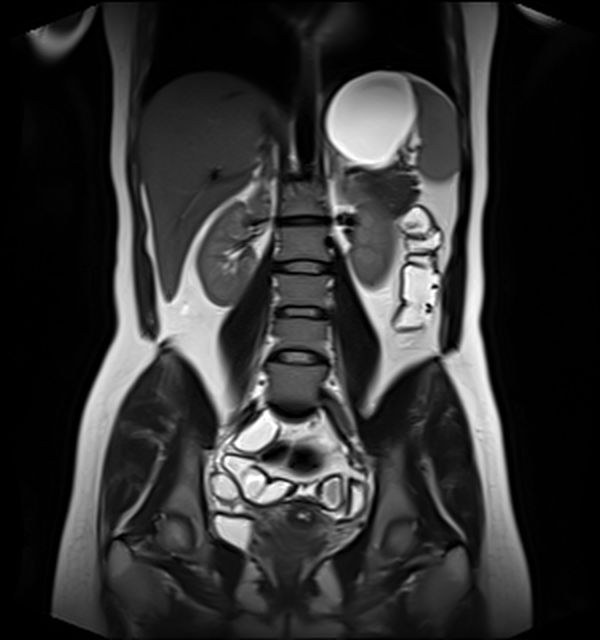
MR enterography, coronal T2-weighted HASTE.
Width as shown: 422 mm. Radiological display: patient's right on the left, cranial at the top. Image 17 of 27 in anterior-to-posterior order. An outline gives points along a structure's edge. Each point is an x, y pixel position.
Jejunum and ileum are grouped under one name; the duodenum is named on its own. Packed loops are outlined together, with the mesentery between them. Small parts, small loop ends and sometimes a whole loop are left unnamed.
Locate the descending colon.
Outline 416,204 431,212 443,232 443,243 437,250 441,283 431,321 415,341 402,345 390,325 400,301 400,268 406,257 404,234 398,222.
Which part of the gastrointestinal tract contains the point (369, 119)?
Stomach.
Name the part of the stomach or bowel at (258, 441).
Sigmoid colon.
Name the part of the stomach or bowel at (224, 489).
Jejunum/ileum.
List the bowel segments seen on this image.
The slice passes through the stomach to the left of the midline, the jejunum/ileum to the right of the midline, the descending colon to the left of the midline and the sigmoid colon on both sides of the midline.